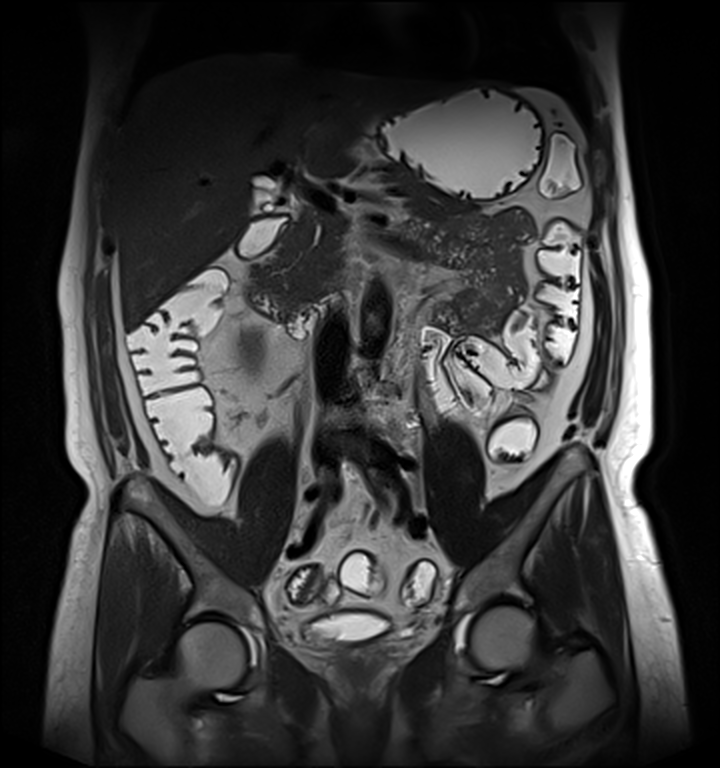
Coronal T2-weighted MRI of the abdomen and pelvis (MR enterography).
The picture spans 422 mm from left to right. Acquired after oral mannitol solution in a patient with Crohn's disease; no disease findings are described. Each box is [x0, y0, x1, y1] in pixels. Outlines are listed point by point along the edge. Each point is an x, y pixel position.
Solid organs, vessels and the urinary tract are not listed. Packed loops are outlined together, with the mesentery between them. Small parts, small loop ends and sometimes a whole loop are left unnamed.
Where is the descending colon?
Outline 544,364 547,364 549,369 557,374 557,379 549,391 534,393 528,389 528,386 540,375 540,372 544,369; box [532, 216, 587, 369].
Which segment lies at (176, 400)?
Ascending colon.
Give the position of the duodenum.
Box [234, 212, 291, 261]; outline 254,278 270,292 275,290 284,302 298,308 334,288 341,288 343,299 325,312 311,339 294,341 277,321 268,321 244,301 244,282 251,282.
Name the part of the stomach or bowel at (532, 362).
Jejunum/ileum.
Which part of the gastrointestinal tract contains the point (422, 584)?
Sigmoid colon.
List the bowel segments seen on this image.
Seen on this image: the stomach, the duodenum, the jejunum/ileum on the left side, the cecum on the right side, the ascending colon on the right side, the transverse colon on both sides, the descending colon on the left side and the sigmoid colon on both sides.